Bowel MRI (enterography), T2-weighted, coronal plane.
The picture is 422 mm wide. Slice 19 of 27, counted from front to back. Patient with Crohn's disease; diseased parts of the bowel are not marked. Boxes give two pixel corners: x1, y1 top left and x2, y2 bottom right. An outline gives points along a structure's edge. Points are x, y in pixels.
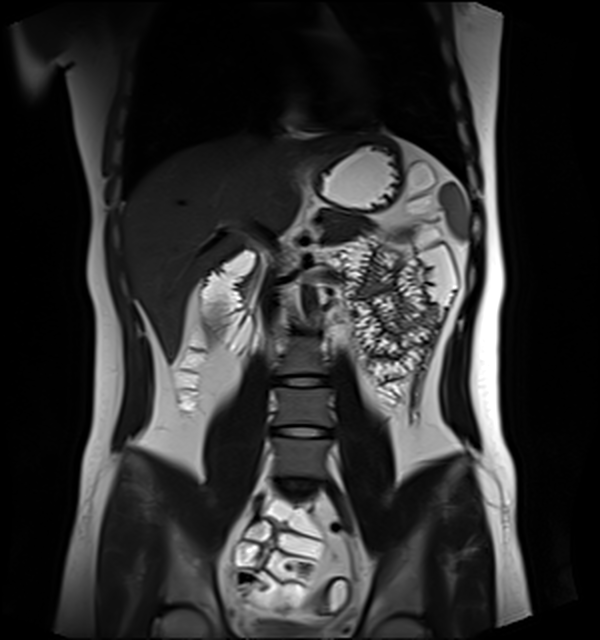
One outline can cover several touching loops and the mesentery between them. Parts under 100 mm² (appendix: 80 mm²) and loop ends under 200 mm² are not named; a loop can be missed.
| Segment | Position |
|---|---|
| stomach | box x1=314 y1=138 x2=405 y2=213 |
| duodenum | box x1=198 y1=248 x2=261 y2=357 |
| jejunum/ileum | box x1=232 y1=500 x2=325 y2=613; box x1=332 y1=234 x2=433 y2=409 |
| ascending colon | box x1=174 y1=336 x2=207 y2=411 |
| descending colon | box x1=406 y1=160 x2=437 y2=215; outline 420,222 437,226 451,248 459,272 459,291 447,312 433,357 427,366 421,401 417,408 419,421 410,425 410,388 414,374 426,355 426,346 434,327 424,293 424,270 412,247 414,228 |
| sigmoid colon | box x1=308 y1=576 x2=351 y2=615 |